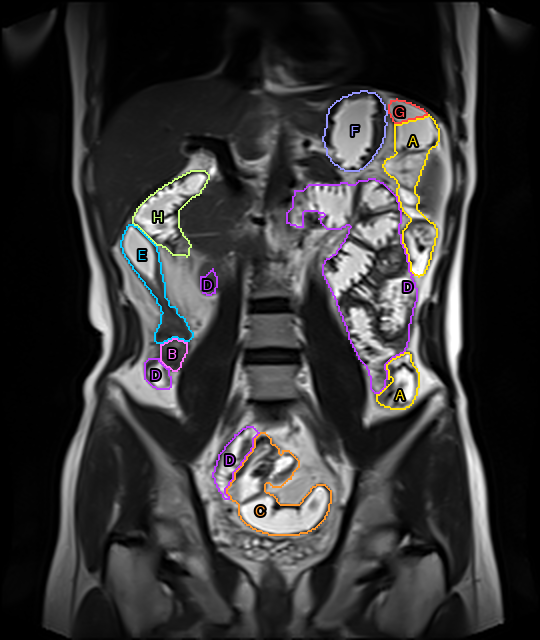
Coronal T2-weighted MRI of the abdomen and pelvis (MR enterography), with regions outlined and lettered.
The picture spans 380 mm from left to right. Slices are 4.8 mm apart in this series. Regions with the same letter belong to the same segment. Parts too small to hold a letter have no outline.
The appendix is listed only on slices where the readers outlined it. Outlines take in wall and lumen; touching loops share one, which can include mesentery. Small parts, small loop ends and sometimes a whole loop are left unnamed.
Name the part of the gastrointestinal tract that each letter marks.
A: descending colon
B: cecum
C: sigmoid colon
D: small bowel
E: ascending colon
F: stomach
G: transverse colon
H: duodenum